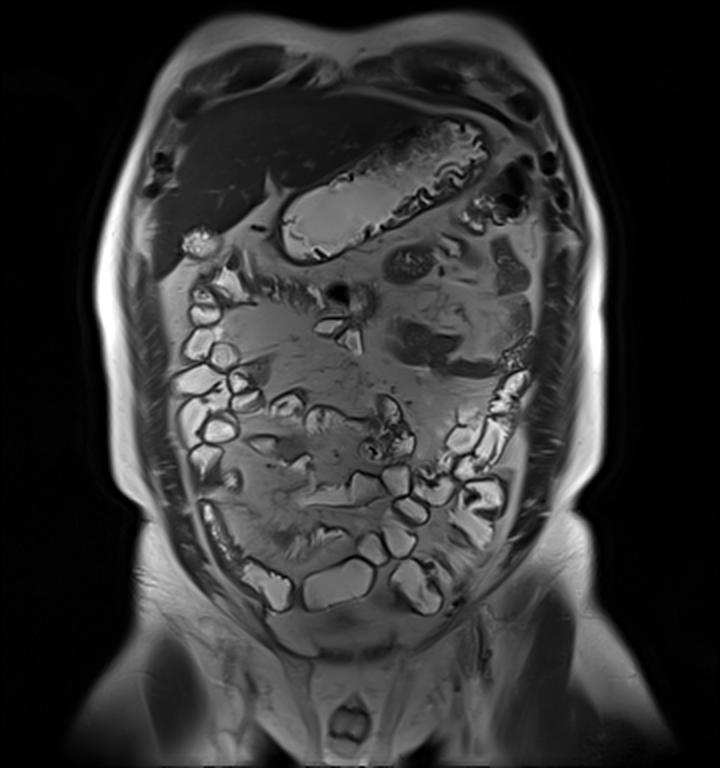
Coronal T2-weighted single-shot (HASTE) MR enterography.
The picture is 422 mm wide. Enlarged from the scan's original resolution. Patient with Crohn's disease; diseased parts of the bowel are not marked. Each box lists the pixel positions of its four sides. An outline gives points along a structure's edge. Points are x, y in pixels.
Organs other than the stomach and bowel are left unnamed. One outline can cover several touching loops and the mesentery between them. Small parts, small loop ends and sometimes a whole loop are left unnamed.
This slice shows the stomach on both sides, the small intestine (jejunum and ileum) on both sides, the transverse colon on both sides and the sigmoid colon.
{"stomach": "outline (448, 114) (469, 114) (481, 120) (493, 136) (487, 167) (473, 185) (443, 203) (426, 207) (411, 223) (378, 233) (325, 263) (294, 265) (278, 253) (274, 218) (288, 194) (329, 180) (368, 152) (417, 134)", "small intestine (jejunum and ileum)": "outline (498, 236) (509, 236) (515, 259) (527, 264) (535, 274) (533, 287) (525, 295) (537, 320) (537, 341) (531, 360) (535, 389) (515, 416) (513, 433) (503, 444) (497, 461) (487, 471) (468, 477) (445, 507) (431, 508) (429, 519) (417, 528) (415, 551) (398, 555) (393, 563) (382, 567) (375, 587) (365, 599) (358, 601) (356, 597) (326, 607) (329, 611) (321, 617) (310, 617) (299, 607) (276, 615) (261, 597) (232, 583) (218, 567) (196, 529) (192, 502) (202, 498) (215, 500) (229, 533) (247, 555) (301, 586) (308, 572) (321, 572) (341, 562) (354, 553) (354, 546) (350, 543) (325, 551) (318, 549) (294, 559) (288, 555) (286, 544) (272, 533) (272, 526) (309, 528) (325, 522) (347, 528) (351, 532) (349, 541) (353, 542) (360, 534) (380, 527) (394, 498) (372, 499) (363, 507) (325, 503) (300, 507) (288, 497) (304, 483) (300, 472) (293, 465) (280, 465) (271, 455) (256, 451) (242, 441) (241, 435) (221, 448) (221, 465) (226, 472) (232, 468) (243, 472) (243, 495) (236, 497) (231, 489) (222, 489) (221, 485) (213, 491) (194, 493) (186, 461) (188, 452) (174, 427) (180, 398) (168, 387) (168, 376) (186, 359) (184, 342) (190, 333) (188, 316) (192, 309) (190, 290) (200, 277) (198, 272) (217, 294) (225, 341) (239, 348) (239, 355) (248, 360) (262, 352) (271, 356) (271, 369) (263, 388) (268, 398) (299, 388) (310, 406) (329, 402) (342, 412) (367, 416) (372, 411) (374, 394) (391, 394) (417, 438) (417, 447) (403, 463) (433, 468) (448, 451) (444, 440) (452, 427) (456, 406) (469, 400) (483, 410) (500, 378) (458, 375) (454, 379) (443, 369) (426, 373) (421, 365) (396, 357) (386, 347) (386, 340) (398, 339) (394, 320) (401, 318) (415, 320) (442, 334) (459, 332) (463, 341) (453, 355) (460, 362) (501, 356) (510, 347) (506, 337) (508, 314) (504, 296) (492, 287) (496, 262) (488, 247), not counting the area inside outline (256, 412) (263, 412) (268, 418) (279, 418) (295, 427) (281, 435) (267, 431) (250, 431) (242, 435) (240, 418) and outline (324, 428) (361, 432) (365, 437) (357, 446) (359, 453) (372, 462) (385, 464) (381, 466) (381, 473) (354, 469) (347, 472) (343, 483) (322, 485) (310, 463) (310, 442) (312, 432); outline (330, 316) (349, 318) (356, 330) (359, 322) (365, 336) (365, 353) (361, 359) (354, 361) (347, 351) (327, 337) (312, 335) (312, 322); outline (446, 234) (463, 238) (469, 249) (481, 258) (479, 263) (466, 267) (440, 261) (405, 285) (394, 285) (384, 277) (382, 260) (388, 252) (408, 242) (419, 244) (426, 240) (431, 240) (436, 246) (445, 246)", "transverse colon": "outline (232, 244) (249, 246) (266, 272) (301, 276) (318, 286) (338, 278) (371, 276) (379, 290) (379, 303) (363, 319) (339, 309) (300, 311) (275, 299) (224, 313) (204, 272) (219, 264); outline (516, 154) (531, 154) (537, 170) (537, 185) (527, 206) (529, 217) (521, 223) (490, 221) (481, 235) (454, 225) (452, 218) (464, 211) (470, 196) (497, 176)", "sigmoid colon": "outline (498, 468) (513, 470) (515, 491) (481, 557) (445, 588) (445, 605) (439, 613) (433, 617) (400, 615) (386, 589) (388, 572) (410, 554) (421, 558) (436, 546) (443, 548) (444, 514) (450, 511) (466, 480)"}